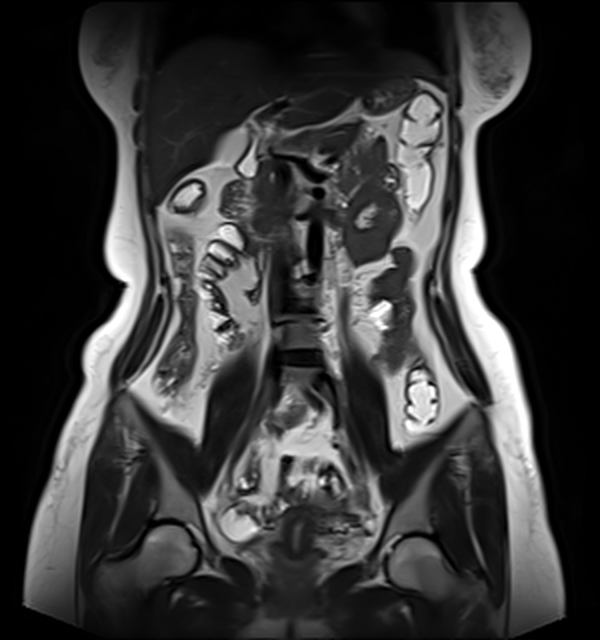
MR enterography, coronal T2-weighted HASTE.
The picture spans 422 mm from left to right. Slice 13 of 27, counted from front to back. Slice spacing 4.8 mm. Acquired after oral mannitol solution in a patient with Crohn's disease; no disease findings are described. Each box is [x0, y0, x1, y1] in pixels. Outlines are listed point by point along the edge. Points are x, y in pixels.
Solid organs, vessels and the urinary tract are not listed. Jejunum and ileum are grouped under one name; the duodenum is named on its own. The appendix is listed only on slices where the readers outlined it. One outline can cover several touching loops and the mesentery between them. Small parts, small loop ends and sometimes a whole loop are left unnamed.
This slice shows the stomach on the patient's left, the duodenum, the jejunum/ileum on both sides of the midline, the cecum on the patient's right, the ascending colon on the patient's right, the transverse colon on both sides of the midline, the descending colon on the patient's left and the sigmoid colon.
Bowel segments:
- Stomach: box [362, 80, 417, 113]
- Duodenum: box [234, 128, 259, 181]; box [254, 246, 269, 273]
- Jejunum/ileum: outline 220,222 237,224 249,240 249,253 238,253 235,256 239,260 239,267 230,269 225,279 217,282 229,302 229,313 241,324 239,331 245,334 237,351 230,351 216,341 216,328 212,325 210,312 200,299 198,264 200,258 206,255 206,240 214,237 214,228; box [218, 180, 253, 219]; outline 252,468 259,470 261,474 261,487 259,491 244,493 237,499 247,500 256,508 263,508 271,506 276,498 283,496 289,502 289,509 283,517 275,521 260,523 259,531 249,539 226,539 224,532 218,529 220,478 227,472 231,483 239,486 240,476 247,474; outline 256,282 259,284 257,297 253,301 248,301 242,295 242,292 244,290 249,290; outline 286,394 301,398 299,402 303,406 301,419 297,425 282,425 279,428 279,435 274,437 268,420 272,416 284,413 286,405 284,396; outline 380,134 387,140 389,161 401,174 401,185 395,195 401,202 403,221 401,229 391,240 391,247 405,246 417,260 415,271 407,276 415,313 409,318 411,331 401,367 393,375 388,375 385,365 370,363 382,343 384,332 372,327 368,319 372,305 368,294 372,278 381,276 396,262 388,253 375,261 354,263 344,243 344,214 348,202 368,180 365,177 358,179 345,197 340,195 336,199 330,188 340,183 340,174 318,165 328,154 357,150 366,142 373,144, excluding the area inside outline 372,202 377,202 379,209 371,218 371,225 358,227 354,223 356,218 360,215 362,208
- Cecum: outline 168,374 187,381 169,400 169,415 164,417 158,403 158,392 152,389 152,380
- Ascending colon: outline 168,228 181,228 195,242 195,269 189,287 195,290 197,296 197,357 191,379 176,377 171,373 156,377 160,358 164,357 178,325 180,312 176,309 176,298 182,291 182,280 174,275 174,262 166,241
- Transverse colon: box [166, 178, 207, 215]; box [394, 90, 443, 223]
- Descending colon: outline 414,346 427,358 427,365 433,372 435,381 406,383 408,368 414,361
- Sigmoid colon: box [308, 460, 347, 499]; box [404, 382, 439, 433]